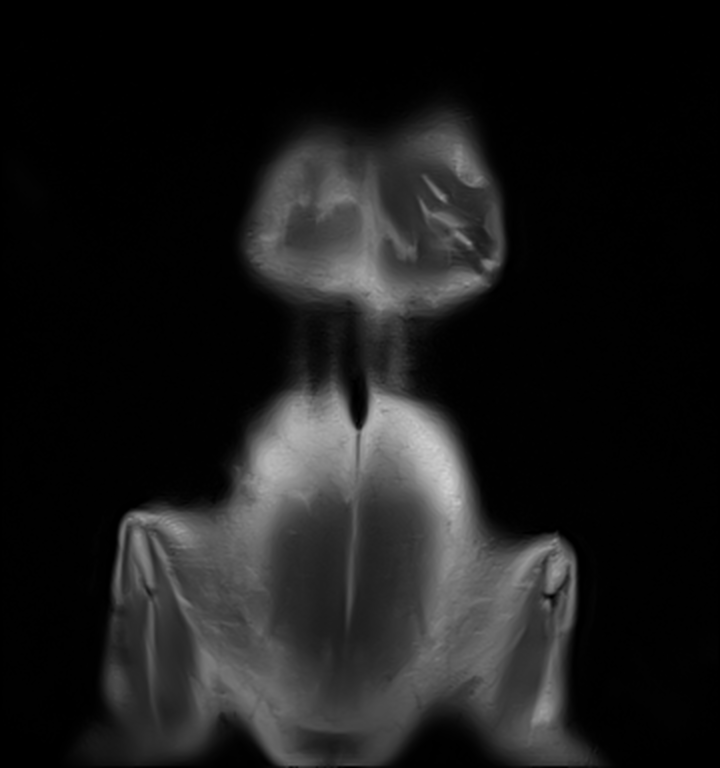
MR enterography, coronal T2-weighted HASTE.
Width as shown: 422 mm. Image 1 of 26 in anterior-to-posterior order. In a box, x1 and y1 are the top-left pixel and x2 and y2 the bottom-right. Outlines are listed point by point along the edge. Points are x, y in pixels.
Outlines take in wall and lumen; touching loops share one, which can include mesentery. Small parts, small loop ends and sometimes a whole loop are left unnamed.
No stomach, small bowel, colon or rectum is identified on this slice.